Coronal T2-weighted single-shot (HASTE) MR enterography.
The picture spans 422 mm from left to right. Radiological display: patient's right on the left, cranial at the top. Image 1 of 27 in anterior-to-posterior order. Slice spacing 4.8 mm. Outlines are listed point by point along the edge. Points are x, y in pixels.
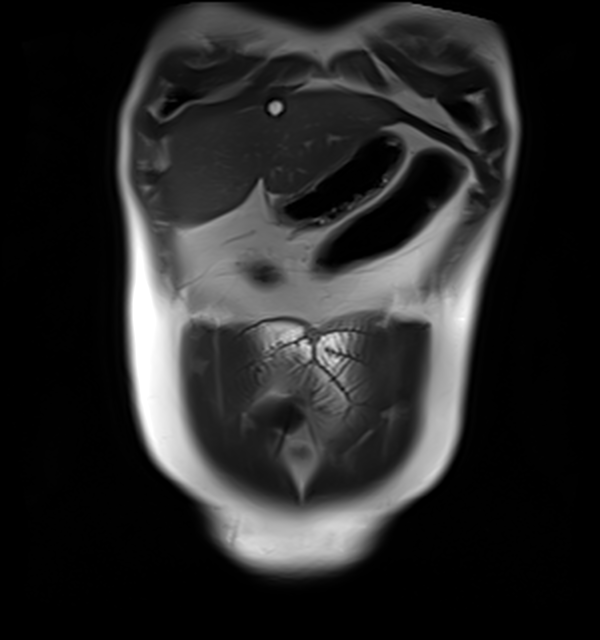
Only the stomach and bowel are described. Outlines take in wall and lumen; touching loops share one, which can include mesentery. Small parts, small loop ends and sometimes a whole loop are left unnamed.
Seen on this image: the stomach, the jejunum/ileum on both sides of the midline, the transverse colon on both sides of the midline and the sigmoid colon.
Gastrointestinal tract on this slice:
- Stomach: outline (380, 132) (393, 132) (403, 142) (403, 159) (385, 182) (381, 193) (362, 201) (329, 227) (284, 229) (276, 223) (274, 208) (280, 200) (294, 188) (313, 182) (324, 170) (355, 152) (370, 134)
- Jejunum/ileum: outline (268, 318) (297, 318) (307, 322) (316, 332) (346, 326) (361, 328) (367, 336) (367, 355) (359, 359) (373, 372) (371, 399) (361, 404) (365, 408) (361, 419) (352, 421) (347, 411) (338, 413) (337, 425) (331, 431) (318, 431) (305, 417) (302, 419) (290, 394) (281, 387) (272, 387) (262, 393) (249, 411) (238, 405) (238, 376) (246, 369) (246, 364) (260, 357) (252, 347) (246, 328)
- Transverse colon: outline (256, 262) (267, 262) (279, 276) (279, 281) (269, 287) (252, 283) (242, 273) (242, 268); outline (426, 148) (439, 148) (451, 154) (465, 168) (455, 195) (395, 251) (341, 273) (316, 275) (312, 271) (312, 258) (322, 240) (348, 218) (369, 208) (389, 192) (410, 160)
- Sigmoid colon: outline (272, 390) (289, 394) (301, 416) (299, 429) (280, 435) (258, 427) (252, 412) (258, 407) (262, 396)